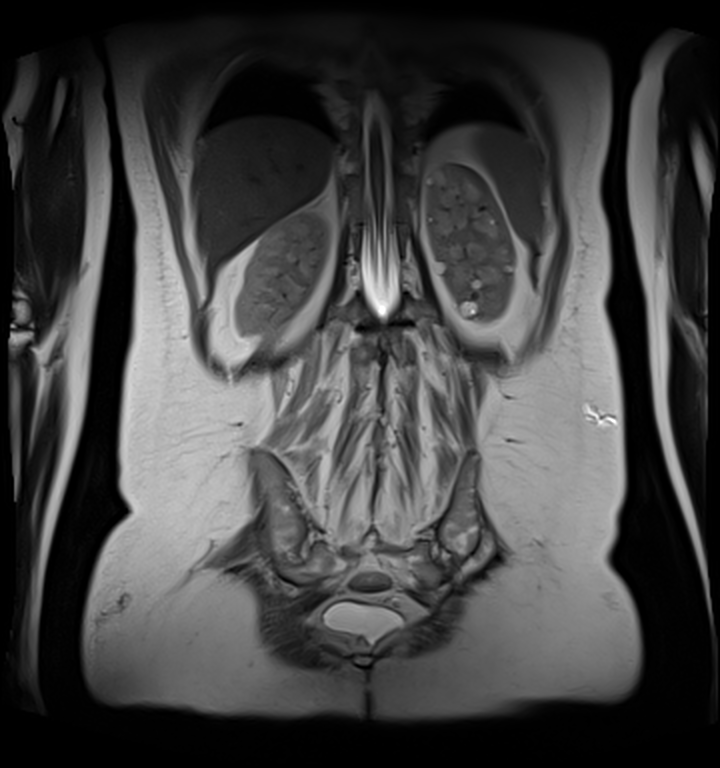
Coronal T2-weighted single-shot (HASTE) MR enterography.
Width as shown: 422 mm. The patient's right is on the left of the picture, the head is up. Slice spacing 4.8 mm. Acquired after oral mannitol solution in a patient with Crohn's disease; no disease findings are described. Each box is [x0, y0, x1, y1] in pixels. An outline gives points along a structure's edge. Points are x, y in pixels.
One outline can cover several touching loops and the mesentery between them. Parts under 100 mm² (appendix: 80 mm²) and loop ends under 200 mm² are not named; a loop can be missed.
The slice passes through the rectum.
The rectum is seen at box [320, 598, 405, 645].